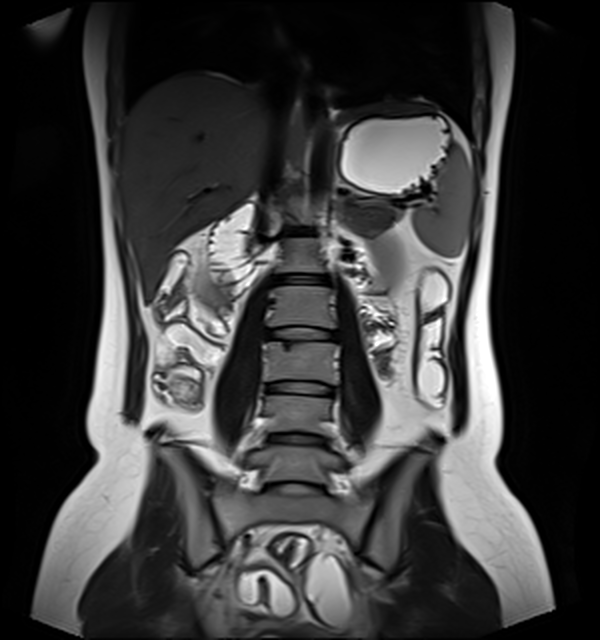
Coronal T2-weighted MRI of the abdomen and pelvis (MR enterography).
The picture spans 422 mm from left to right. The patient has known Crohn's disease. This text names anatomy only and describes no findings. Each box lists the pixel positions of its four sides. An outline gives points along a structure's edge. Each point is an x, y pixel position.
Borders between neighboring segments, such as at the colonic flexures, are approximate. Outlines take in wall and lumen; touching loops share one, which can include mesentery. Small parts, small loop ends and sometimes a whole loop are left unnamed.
This slice shows the stomach on the patient's left, the duodenum on the patient's right, the jejunum/ileum on both sides of the midline, the ascending colon on the patient's right, the transverse colon on the patient's right, the descending colon on the patient's left and the sigmoid colon.
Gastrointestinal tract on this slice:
- Stomach: box left=336, top=112, right=453, bottom=195
- Duodenum: box left=206, top=200, right=257, bottom=301
- Jejunum/ileum: outline (194, 302) (205, 304) (210, 312) (227, 318) (229, 322) (229, 339) (223, 346) (221, 361) (215, 365) (200, 363) (185, 349) (174, 347) (171, 337) (162, 335) (168, 326) (184, 323) (188, 308); outline (176, 380) (199, 384) (205, 398) (201, 409) (195, 413) (186, 413) (190, 410) (170, 391) (172, 382); box left=234, top=560, right=297, bottom=617; outline (360, 260) (371, 280) (371, 293) (385, 296) (397, 312) (397, 343) (391, 352) (391, 379) (380, 377) (376, 362) (368, 353) (364, 328) (358, 315) (360, 292) (354, 278) (358, 273) (356, 264)
- Ascending colon: outline (162, 336) (171, 338) (174, 348) (185, 350) (201, 366) (197, 371) (203, 382) (203, 389) (199, 383) (188, 383) (183, 379) (176, 379) (169, 386) (171, 395) (183, 402) (185, 409) (189, 411) (178, 411) (173, 405) (166, 409) (161, 401) (152, 397) (150, 356) (152, 348); outline (162, 286) (170, 290) (183, 288) (183, 293) (189, 300) (183, 321) (170, 323) (167, 329) (160, 327) (154, 317) (154, 304) (158, 299) (156, 292)
- Transverse colon: box left=160, top=248, right=191, bottom=289
- Descending colon: box left=412, top=266, right=451, bottom=409
- Sigmoid colon: outline (280, 532) (299, 532) (309, 536) (316, 554) (329, 556) (341, 566) (351, 598) (347, 619) (341, 629) (322, 623) (306, 609) (302, 579) (306, 564) (299, 571) (288, 571) (283, 561) (274, 559) (266, 551) (268, 542)